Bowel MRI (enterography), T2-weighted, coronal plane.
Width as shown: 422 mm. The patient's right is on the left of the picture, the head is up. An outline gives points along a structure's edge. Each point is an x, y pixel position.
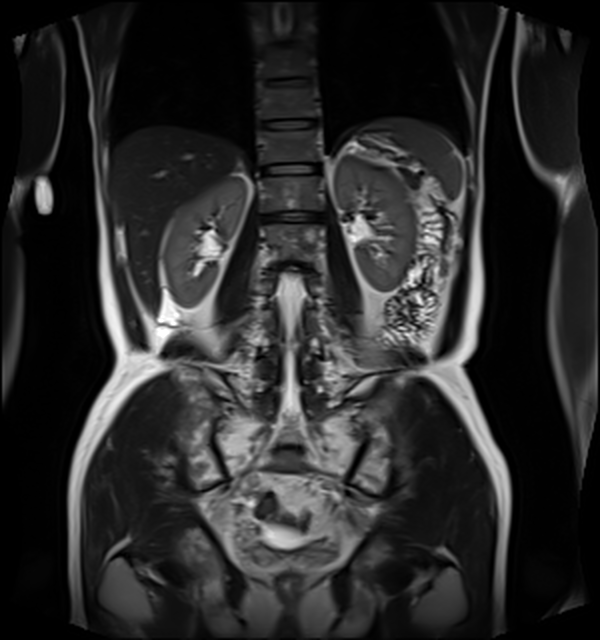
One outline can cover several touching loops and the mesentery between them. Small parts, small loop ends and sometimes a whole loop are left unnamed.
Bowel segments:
- Stomach: outline 374,130 391,132 393,139 407,153 403,157 392,159 362,157 346,151 346,144 352,138
- Small intestine: outline 426,204 433,208 441,222 439,275 443,281 437,292 439,305 435,325 431,333 417,343 384,345 380,341 384,302 400,285 414,257 418,228 422,227 416,212
- Ascending colon: outline 164,286 169,288 175,303 181,308 183,323 171,335 160,337 156,333 154,314
- Descending colon: outline 432,198 436,202 443,204 448,210 451,210 455,214 455,219 451,226 449,249 445,256 445,259 447,260 447,273 443,277 440,275 440,262 442,261 442,230 444,229 444,220 438,213 436,206 432,203
- Sigmoid colon: outline 266,490 275,492 279,509 291,514 295,525 262,521 254,515 258,496
- Rectum: outline 288,568 303,574 303,585 293,597 282,595 274,587 274,576